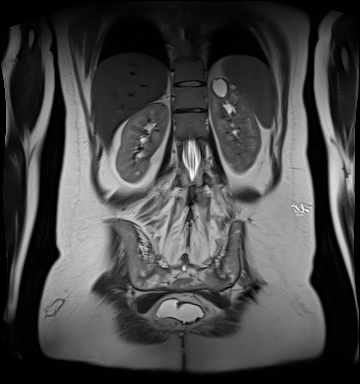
Magnetic resonance enterography at 3 T, coronal T2 HASTE.
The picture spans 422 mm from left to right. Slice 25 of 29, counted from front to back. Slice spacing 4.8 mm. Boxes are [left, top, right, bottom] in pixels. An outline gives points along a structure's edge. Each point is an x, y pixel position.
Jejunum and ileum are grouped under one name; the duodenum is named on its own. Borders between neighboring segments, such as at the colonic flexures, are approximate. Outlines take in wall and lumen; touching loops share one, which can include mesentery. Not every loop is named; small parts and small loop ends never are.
This slice shows the rectum.
Gastrointestinal tract on this slice:
- Rectum: box [155, 297, 204, 324]